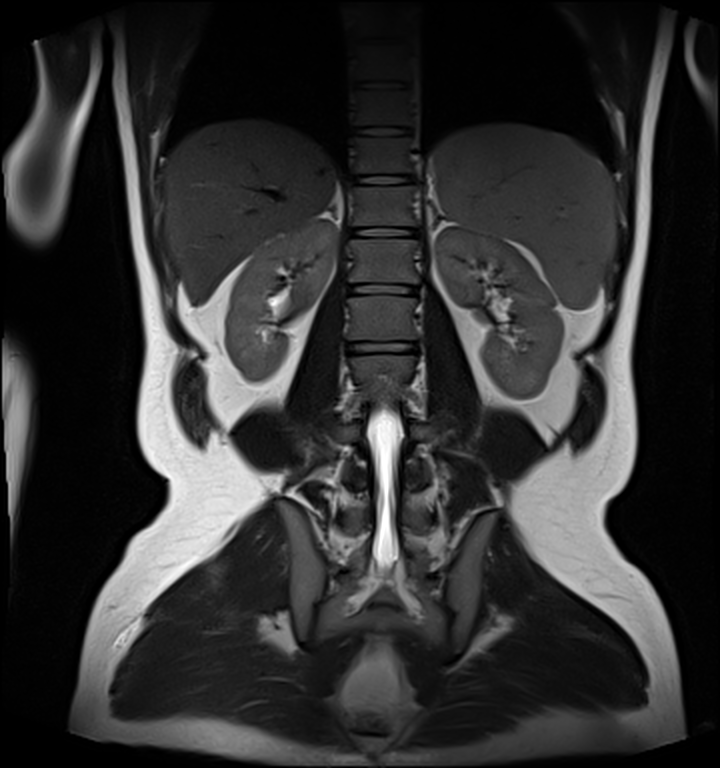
Coronal T2-weighted MRI of the abdomen and pelvis (MR enterography).
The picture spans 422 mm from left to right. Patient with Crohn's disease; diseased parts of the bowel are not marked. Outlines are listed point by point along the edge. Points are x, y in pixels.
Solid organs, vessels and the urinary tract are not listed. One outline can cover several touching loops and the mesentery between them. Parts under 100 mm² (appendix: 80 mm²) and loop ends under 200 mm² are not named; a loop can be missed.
Seen on this image: the rectum.
Gastrointestinal tract on this slice:
- Rectum: outline (380, 650) (389, 652) (397, 664) (403, 684) (401, 703) (389, 713) (342, 707) (338, 692) (344, 676) (364, 654)